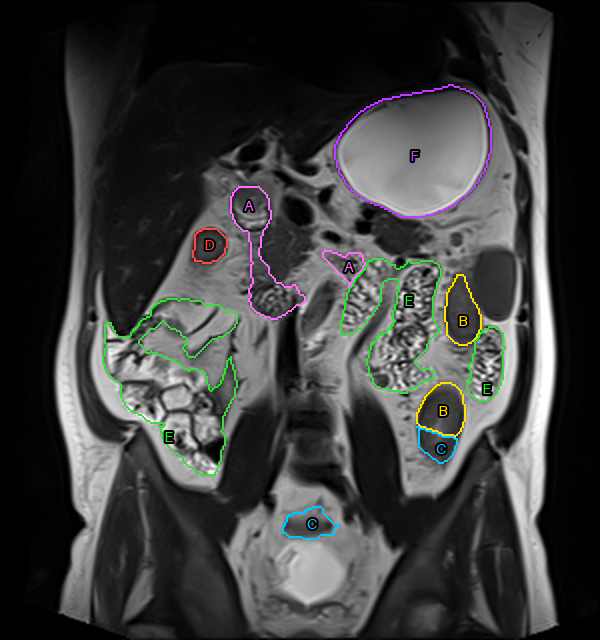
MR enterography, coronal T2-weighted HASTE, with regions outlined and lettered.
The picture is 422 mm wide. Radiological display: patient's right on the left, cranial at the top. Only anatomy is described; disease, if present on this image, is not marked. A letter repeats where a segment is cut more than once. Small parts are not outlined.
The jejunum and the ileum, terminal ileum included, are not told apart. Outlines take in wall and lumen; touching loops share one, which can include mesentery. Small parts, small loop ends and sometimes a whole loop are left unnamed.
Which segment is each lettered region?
A: duodenum
B: descending colon
C: sigmoid colon
D: ascending colon
E: small intestine
F: stomach